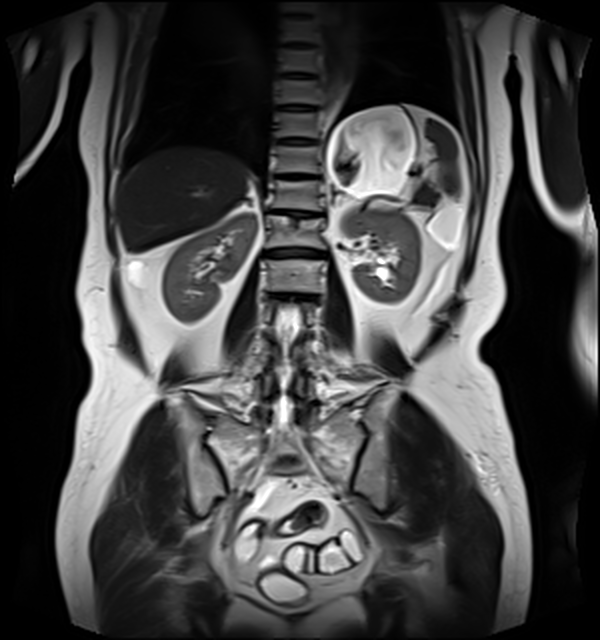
Coronal T2-weighted MRI of the abdomen and pelvis (MR enterography).
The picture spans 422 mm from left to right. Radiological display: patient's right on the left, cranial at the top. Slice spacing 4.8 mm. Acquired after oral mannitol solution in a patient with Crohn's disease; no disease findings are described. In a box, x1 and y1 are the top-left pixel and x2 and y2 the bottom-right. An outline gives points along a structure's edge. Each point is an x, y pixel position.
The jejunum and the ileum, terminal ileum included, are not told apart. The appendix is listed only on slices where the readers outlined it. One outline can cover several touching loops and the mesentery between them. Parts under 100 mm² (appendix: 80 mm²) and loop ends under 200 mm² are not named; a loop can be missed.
Stomach and bowel:
- Stomach: box x1=326 y1=104 x2=419 y2=199
- Small bowel: outline 264,480 275,482 273,493 253,515 250,515 243,522 239,537 231,545 228,545 228,534 234,525 234,516 240,508 243,508 250,501 250,490 258,482
- Descending colon: outline 448,256 449,271 443,278 441,287 435,292 425,309 412,315 412,308 422,297 422,292 428,289 436,272 442,267 442,262; box x1=424 y1=198 x2=467 y2=251
- Sigmoid colon: outline 306,500 319,500 325,504 329,517 323,527 312,527 293,537 264,535 259,542 259,549 251,559 242,561 234,555 232,546 240,537 246,520 263,518 268,524 273,524; box x1=258 y1=554 x2=277 y2=569; box x1=280 y1=528 x2=365 y2=575
- Rectum: box x1=256 y1=566 x2=309 y2=605